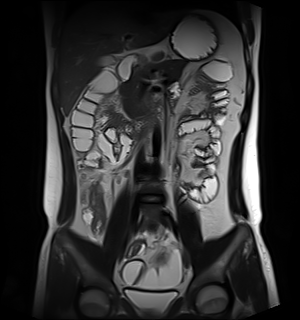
Coronal T2-weighted MRI of the abdomen and pelvis (MR enterography).
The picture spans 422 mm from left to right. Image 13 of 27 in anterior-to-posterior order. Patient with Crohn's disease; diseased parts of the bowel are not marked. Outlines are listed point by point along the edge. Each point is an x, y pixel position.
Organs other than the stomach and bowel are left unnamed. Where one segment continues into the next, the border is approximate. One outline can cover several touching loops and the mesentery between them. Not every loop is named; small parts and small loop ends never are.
The stomach is seen at outline 196,13 205,16 214,22 220,35 220,45 215,52 202,60 187,61 182,59 171,49 169,44 169,35 176,23 182,17.
The duodenum lies in 3 separate regions: outline 126,54 135,55 136,59 132,62 133,70 131,75 125,82 122,82 117,76 115,67; outline 157,109 161,110 162,116 160,118 155,116 151,119 150,122 144,130 143,136 140,137 139,134 135,131 131,122 134,119 137,121 143,121 144,119; outline 175,82 180,83 180,94 174,104 174,113 172,114 168,111 168,100 173,93 171,91 169,92 166,88 170,87.
The small bowel lies in 4 separate regions: outline 110,105 114,106 115,110 125,116 131,123 133,134 130,136 133,139 134,143 122,161 113,163 102,156 100,158 102,163 101,167 91,167 87,165 82,169 78,169 76,166 77,159 83,157 95,144 97,116 101,110 107,108; outline 98,182 100,183 102,189 101,213 103,217 103,227 100,236 96,237 93,233 93,226 84,224 81,212 82,209 89,205 93,210 95,209; outline 138,238 147,239 148,244 145,247 143,252 141,254 134,255 132,257 124,257 123,255 127,250 129,245; outline 194,72 199,72 207,79 218,84 226,83 230,95 225,119 223,124 219,126 222,132 220,138 222,141 222,150 215,174 219,180 219,189 216,196 210,202 205,204 194,202 189,197 179,203 181,193 179,189 180,184 190,182 198,187 204,179 197,177 197,174 204,168 192,169 190,164 195,157 195,145 198,145 202,149 210,140 206,130 178,136 179,124 190,118 185,117 178,122 178,119 184,113 184,110 186,108 190,108 190,113 196,115 209,105 209,101 205,97 203,91 200,91 194,95 188,94 189,90 196,84.
The ascending colon occupies outline 86,88 91,94 102,94 102,99 95,111 93,145 87,151 82,153 75,150 71,141 69,128 70,116.
The transverse colon occupies outline 103,70 110,70 116,76 119,83 118,87 111,94 91,93 88,90 87,83.
The descending colon lies in 2 separate regions: outline 176,159 178,160 180,164 180,173 178,176 177,172 174,170 174,164 177,160; outline 221,46 223,46 229,64 234,69 234,74 227,82 218,83 204,76 198,71 198,68 208,60 212,59.
The sigmoid colon occupies outline 177,248 181,250 183,257 184,277 179,284 161,291 143,292 134,289 123,282 119,269 127,260 142,258 149,267 154,267 156,269 159,264 165,262 169,258 170,252.